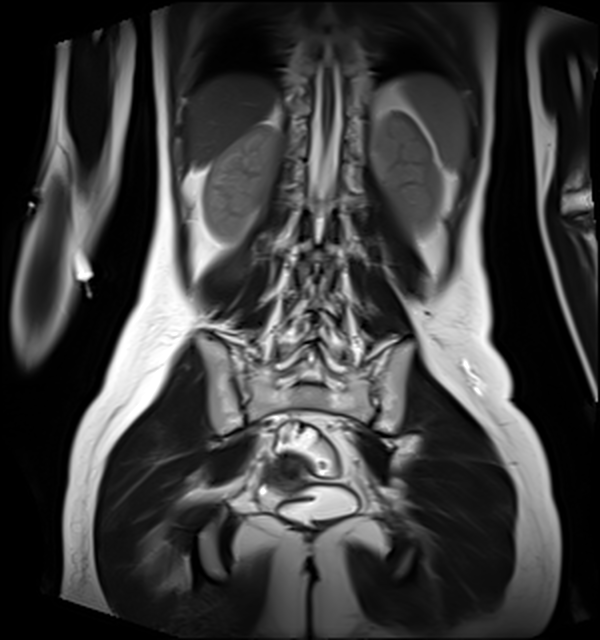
Coronal T2-weighted single-shot (HASTE) MR enterography.
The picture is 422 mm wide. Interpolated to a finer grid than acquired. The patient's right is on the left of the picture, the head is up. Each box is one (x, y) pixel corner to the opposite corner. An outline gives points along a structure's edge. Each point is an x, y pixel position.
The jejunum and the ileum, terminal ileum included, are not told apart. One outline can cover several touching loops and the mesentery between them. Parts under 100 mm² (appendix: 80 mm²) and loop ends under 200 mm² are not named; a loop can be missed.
Sigmoid colon: box (272, 420) to (337, 479).
Rectum, 2 separate parts: box (276, 482) to (361, 529); outline 334,452 339,456 341,462 341,475 335,479 328,479 334,467.